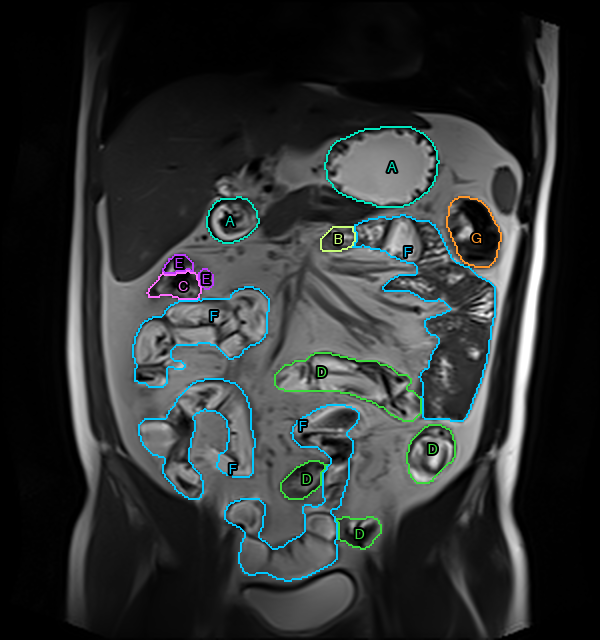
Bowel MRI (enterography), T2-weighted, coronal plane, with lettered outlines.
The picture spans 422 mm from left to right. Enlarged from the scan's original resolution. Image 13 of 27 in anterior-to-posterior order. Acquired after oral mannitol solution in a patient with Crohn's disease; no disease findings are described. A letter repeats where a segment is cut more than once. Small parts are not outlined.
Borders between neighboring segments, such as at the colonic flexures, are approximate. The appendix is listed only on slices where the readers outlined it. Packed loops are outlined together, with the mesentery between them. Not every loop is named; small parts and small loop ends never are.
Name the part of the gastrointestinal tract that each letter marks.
A: stomach
B: duodenum
C: ascending colon
D: sigmoid colon
E: transverse colon
F: small intestine
G: descending colon